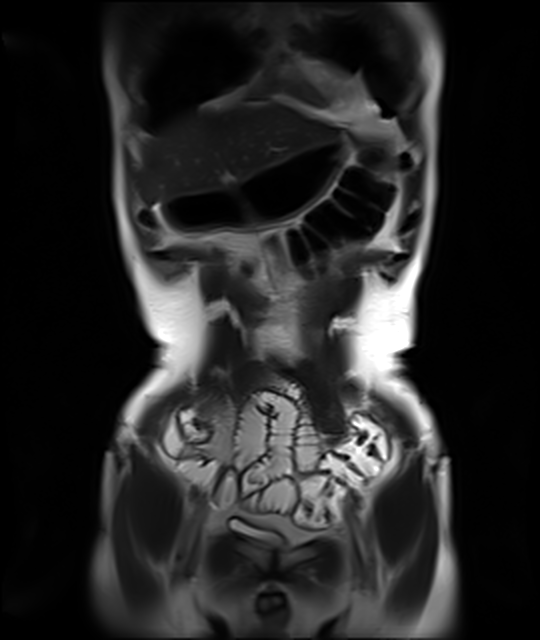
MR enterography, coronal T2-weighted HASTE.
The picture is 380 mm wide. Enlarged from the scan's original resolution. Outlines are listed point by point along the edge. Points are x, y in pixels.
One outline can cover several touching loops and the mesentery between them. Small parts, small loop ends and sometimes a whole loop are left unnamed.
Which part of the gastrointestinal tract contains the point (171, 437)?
Jejunum/ileum.
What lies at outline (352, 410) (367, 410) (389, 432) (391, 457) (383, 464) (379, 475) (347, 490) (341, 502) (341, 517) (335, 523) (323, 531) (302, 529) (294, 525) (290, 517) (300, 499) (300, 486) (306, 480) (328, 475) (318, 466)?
Sigmoid colon.
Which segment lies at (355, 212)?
Transverse colon.
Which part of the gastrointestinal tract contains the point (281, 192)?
Stomach.
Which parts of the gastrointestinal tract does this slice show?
Seen on this image: the stomach on both sides of the midline, the jejunum/ileum on both sides of the midline, the transverse colon and the sigmoid colon.